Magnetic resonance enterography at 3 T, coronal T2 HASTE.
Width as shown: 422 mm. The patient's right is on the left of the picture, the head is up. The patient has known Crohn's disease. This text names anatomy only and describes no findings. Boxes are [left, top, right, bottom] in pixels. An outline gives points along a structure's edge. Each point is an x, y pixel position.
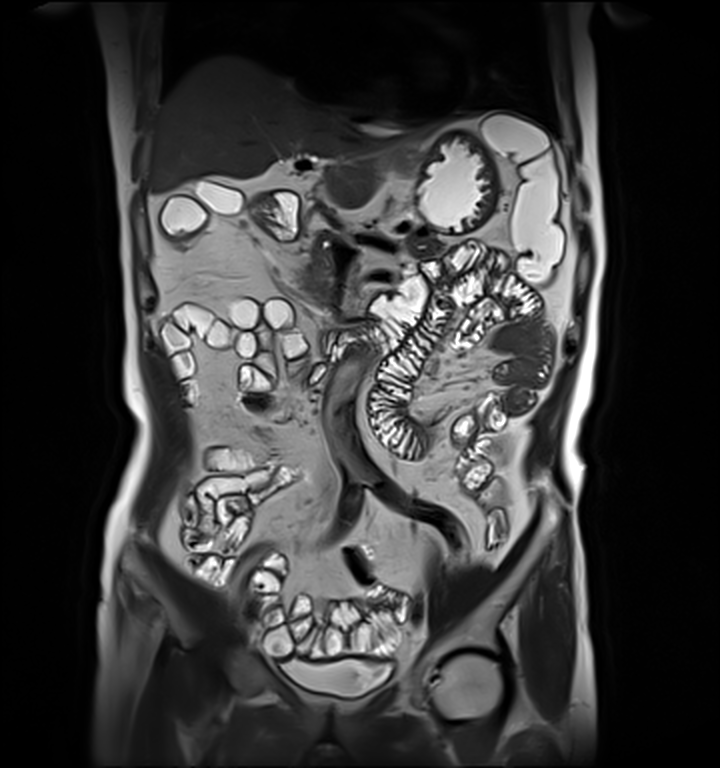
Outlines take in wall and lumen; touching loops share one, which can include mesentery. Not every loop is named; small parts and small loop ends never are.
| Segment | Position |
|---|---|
| stomach | box [248, 190, 273, 229]; box [412, 128, 501, 235] |
| duodenum | box [266, 188, 301, 243]; outline 402,256 415,258 421,273 429,278 427,311 409,335 387,353 380,353 375,345 354,343 347,346 341,359 328,363 320,351 320,332 326,328 361,326 374,292 398,289 404,271 |
| small intestine (jejunum and ileum) | outline 242,292 253,292 262,302 283,296 295,306 295,325 291,327 305,336 309,371 293,383 288,381 280,339 286,330 276,329 273,351 279,377 271,390 275,401 269,409 248,411 236,403 236,372 248,358 236,355 233,349 212,349 192,331 191,357 195,365 191,377 199,386 199,403 190,405 170,367 170,356 164,351 160,318 169,318 176,304 195,302 233,328 228,306; outline 216,444 251,450 262,462 297,466 305,475 249,508 253,512 253,529 239,550 239,565 223,587 212,589 192,575 184,563 188,550 182,543 180,524 182,500 210,473 200,466 204,452; outline 272,552 281,552 289,560 277,601 287,606 296,596 311,594 313,621 322,626 326,625 324,610 330,600 369,598 368,590 378,582 383,582 388,590 405,592 409,615 399,624 401,647 387,655 342,651 331,657 300,655 293,649 285,655 264,651 260,642 270,630 258,615 260,600 246,589 246,580 256,562; outline 466,238 503,248 519,279 541,294 545,321 553,326 557,336 555,367 549,366 547,383 541,389 531,390 539,394 535,407 529,413 506,417 497,431 482,431 477,436 478,440 489,440 489,451 483,455 493,462 491,477 481,491 464,489 456,477 454,460 464,446 450,443 450,426 454,416 467,414 474,404 486,399 488,392 503,392 510,387 494,383 492,372 498,362 517,358 518,352 496,351 490,345 490,336 494,328 511,319 494,321 469,349 450,345 467,305 460,307 456,303 455,311 439,328 435,349 421,368 407,400 407,411 427,436 427,451 417,463 400,459 380,445 366,423 366,396 374,387 378,358 410,335 432,303 436,286 427,273 422,273 422,258 447,254 448,248 |
| transverse colon | box [158, 194, 209, 251] |
| descending colon | outline 492,476 501,476 507,482 509,501 507,503 503,501 488,503 486,501 485,509 482,511 478,504 462,491 462,488 477,494 486,489; outline 488,112 513,112 543,126 555,144 561,174 559,221 565,230 565,257 555,270 557,279 547,287 526,283 514,269 518,254 508,241 508,210 520,180 514,164 498,155 484,134 478,133 478,124 |
| sigmoid colon | box [338, 544, 377, 585]; box [482, 502, 511, 551] |